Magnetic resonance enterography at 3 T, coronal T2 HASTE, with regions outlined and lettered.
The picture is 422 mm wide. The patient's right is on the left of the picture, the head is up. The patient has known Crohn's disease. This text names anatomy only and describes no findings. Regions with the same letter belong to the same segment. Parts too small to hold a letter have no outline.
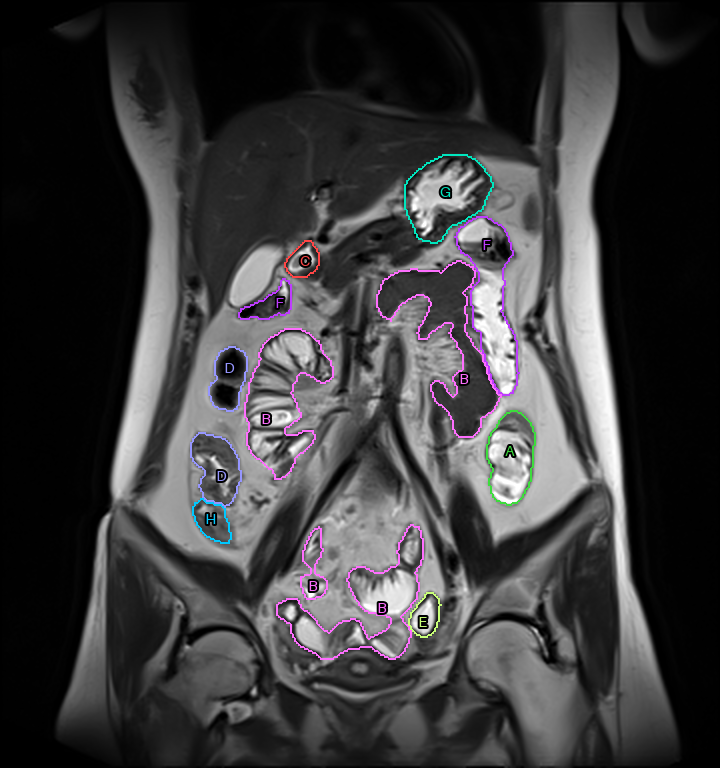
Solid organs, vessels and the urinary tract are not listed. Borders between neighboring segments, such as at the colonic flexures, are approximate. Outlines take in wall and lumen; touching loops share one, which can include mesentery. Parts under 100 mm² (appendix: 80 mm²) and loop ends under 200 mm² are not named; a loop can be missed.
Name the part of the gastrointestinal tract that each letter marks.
A: descending colon
B: jejunum/ileum
C: duodenum
D: ascending colon
E: sigmoid colon
F: transverse colon
G: stomach
H: cecum